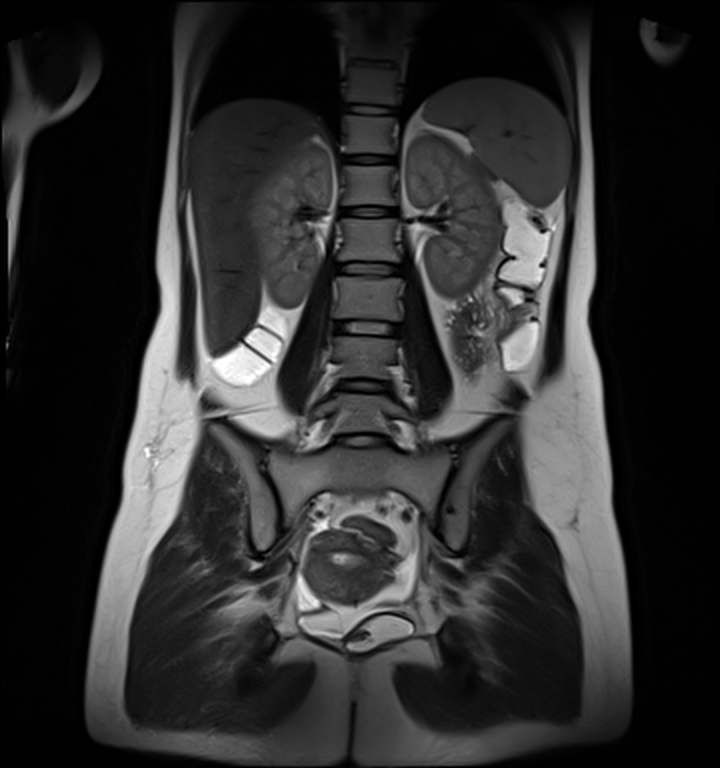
Coronal T2-weighted single-shot (HASTE) MR enterography.
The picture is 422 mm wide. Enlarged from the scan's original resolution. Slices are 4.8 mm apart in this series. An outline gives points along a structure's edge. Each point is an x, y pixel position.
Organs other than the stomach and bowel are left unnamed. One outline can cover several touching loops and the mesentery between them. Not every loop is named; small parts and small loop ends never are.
Seen on this image: the small bowel on the patient's left, the ascending colon on the patient's right, the descending colon on the patient's left, the sigmoid colon and the rectum.
Small bowel: outline 476,290 497,298 507,310 509,319 501,329 487,336 485,361 471,375 466,375 454,363 444,316 448,302 459,302.
The ascending colon lies at outline 264,306 277,310 285,320 283,351 277,363 253,383 230,385 218,377 212,358 227,352 256,323.
Descending colon: outline 508,196 517,196 528,206 555,218 545,277 535,294 541,324 537,349 531,363 517,373 502,371 498,363 496,334 510,316 492,291 496,268 504,257 500,247 504,233 500,208.
Sigmoid colon: outline 346,516 369,516 383,522 397,536 397,543 388,547 376,543 371,535 364,535 363,529 342,527.
The rectum lies at outline 384,610 411,618 415,624 413,635 401,641 384,643 365,653 352,653 342,645 340,638 348,630 370,614.